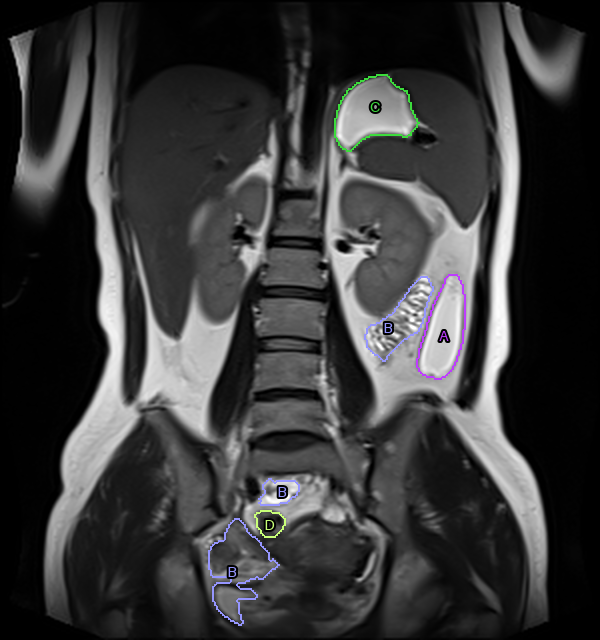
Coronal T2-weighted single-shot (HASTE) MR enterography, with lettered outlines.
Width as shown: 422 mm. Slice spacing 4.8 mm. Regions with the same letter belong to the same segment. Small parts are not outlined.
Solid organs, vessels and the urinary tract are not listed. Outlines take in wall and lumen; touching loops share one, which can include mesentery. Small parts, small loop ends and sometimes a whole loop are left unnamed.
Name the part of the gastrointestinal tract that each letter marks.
A: descending colon
B: small bowel
C: stomach
D: sigmoid colon